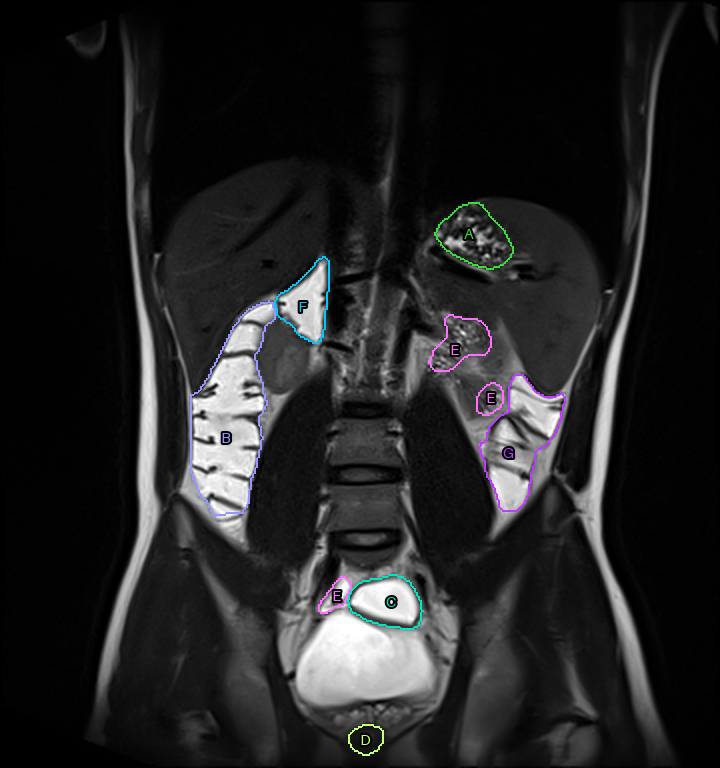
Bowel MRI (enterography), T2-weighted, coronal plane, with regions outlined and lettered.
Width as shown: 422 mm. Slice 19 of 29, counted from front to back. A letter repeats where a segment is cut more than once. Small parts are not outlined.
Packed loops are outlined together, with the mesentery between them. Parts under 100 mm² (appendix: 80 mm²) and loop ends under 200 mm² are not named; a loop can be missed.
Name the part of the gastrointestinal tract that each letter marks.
A: stomach
B: ascending colon
C: sigmoid colon
D: rectum
E: small intestine
F: duodenum
G: descending colon